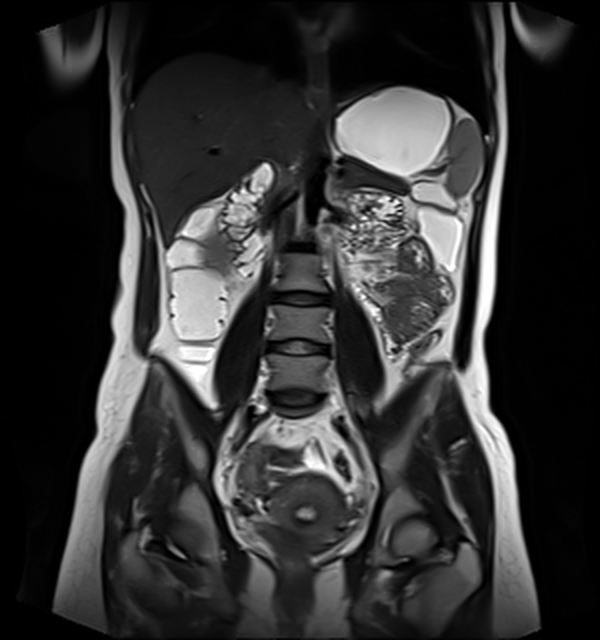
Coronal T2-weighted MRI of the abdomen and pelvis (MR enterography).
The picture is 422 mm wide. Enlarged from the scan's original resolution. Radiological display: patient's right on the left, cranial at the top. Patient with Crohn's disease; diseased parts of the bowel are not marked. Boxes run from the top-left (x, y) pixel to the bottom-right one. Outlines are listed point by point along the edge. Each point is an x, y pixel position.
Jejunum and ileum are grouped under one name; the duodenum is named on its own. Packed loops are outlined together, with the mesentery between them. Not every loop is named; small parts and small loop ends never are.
The slice passes through the stomach to the left of the midline, the duodenum, the small intestine, the ascending colon to the right of the midline, the transverse colon to the left of the midline, the descending colon to the left of the midline and the sigmoid colon to the left of the midline.
Bowel segments:
- Stomach: box (330, 84) to (455, 179)
- Duodenum: outline 262,160 275,166 275,183 263,196 255,218 255,229 265,242 265,255 255,277 242,279 234,271 234,252 228,238 216,229 216,216 226,196
- Small intestine: outline 310,440 319,442 323,450 323,469 314,471 305,465 286,467 266,463 268,470 285,472 285,477 275,483 263,482 269,497 250,495 238,485 238,468 244,461 250,444 281,446 288,452 299,452; outline 356,190 383,190 399,196 405,204 405,217 415,233 423,238 433,265 451,278 455,288 451,307 439,316 433,329 414,337 399,359 388,359 378,324 352,289 352,284 360,281 362,272 357,265 348,263 342,253 344,226 348,221 344,198
- Ascending colon: box (164, 204) to (229, 375)
- Transverse colon: outline 426,178 445,180 453,188 459,215 465,224 465,251 455,273 442,269 430,244 414,229 416,202 410,190 414,182
- Descending colon: outline 434,328 443,330 441,343 428,349 417,360 415,379 404,379 402,364 406,346 414,338 423,336
- Sigmoid colon: box (332, 450) to (351, 485)